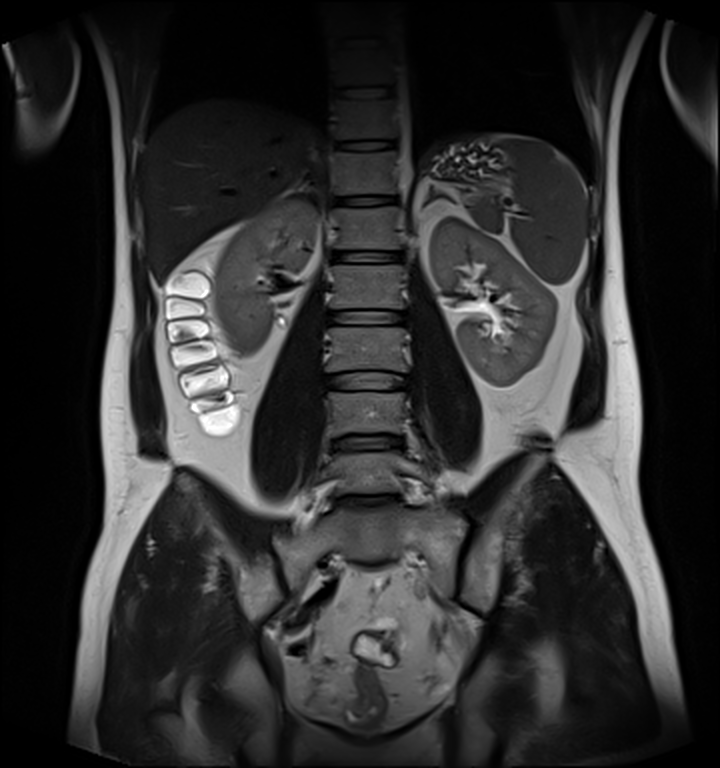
Coronal T2-weighted single-shot (HASTE) MR enterography.
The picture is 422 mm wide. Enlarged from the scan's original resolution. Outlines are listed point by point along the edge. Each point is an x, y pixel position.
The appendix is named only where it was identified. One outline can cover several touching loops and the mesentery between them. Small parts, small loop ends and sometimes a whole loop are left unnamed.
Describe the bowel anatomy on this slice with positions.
This slice shows the stomach on the patient's left, the ascending colon on the patient's right, the sigmoid colon and the rectum.
The stomach lies at outline 478,136 487,136 505,148 509,156 505,173 473,183 440,179 432,173 430,156 436,150 454,140.
Ascending colon: outline 190,268 211,274 211,293 203,300 205,317 229,368 229,387 241,408 239,425 225,437 210,437 202,431 178,387 176,370 168,361 164,286 172,276.
Sigmoid colon: outline 384,618 395,618 397,620 399,635 401,636 399,645 393,639 388,639 377,631 370,631 379,628 380,622.
Rectum: outline 362,630 377,632 393,640 399,650 399,663 395,667 375,668 387,696 387,713 379,727 369,731 350,727 342,717 342,712 358,697 354,685 358,662 350,653 350,642 354,634.